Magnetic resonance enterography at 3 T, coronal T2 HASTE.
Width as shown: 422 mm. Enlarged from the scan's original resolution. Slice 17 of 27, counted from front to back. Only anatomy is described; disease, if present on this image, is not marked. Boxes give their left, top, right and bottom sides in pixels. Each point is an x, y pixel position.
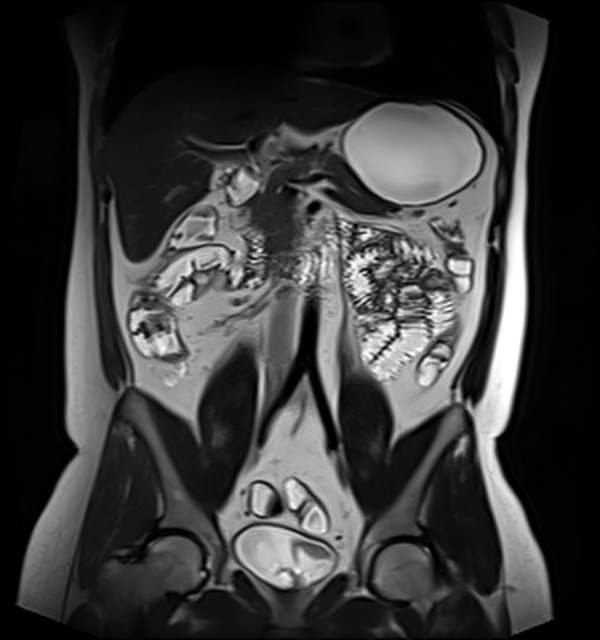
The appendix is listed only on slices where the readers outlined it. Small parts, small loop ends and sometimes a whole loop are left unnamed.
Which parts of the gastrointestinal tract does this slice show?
The slice passes through the stomach to the left of the midline, the duodenum on both sides of the midline, the small bowel on both sides of the midline, the appendix to the right of the midline, the cecum to the right of the midline, the ascending colon to the right of the midline, the transverse colon to the right of the midline, the descending colon to the left of the midline and the sigmoid colon.
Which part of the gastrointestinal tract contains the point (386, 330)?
Small bowel.
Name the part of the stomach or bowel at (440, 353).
Descending colon.
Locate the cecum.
Box left=128, top=328, right=189, bottom=365.
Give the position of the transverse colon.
Box left=170, top=204, right=219, bottom=241.
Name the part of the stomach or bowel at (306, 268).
Duodenum.